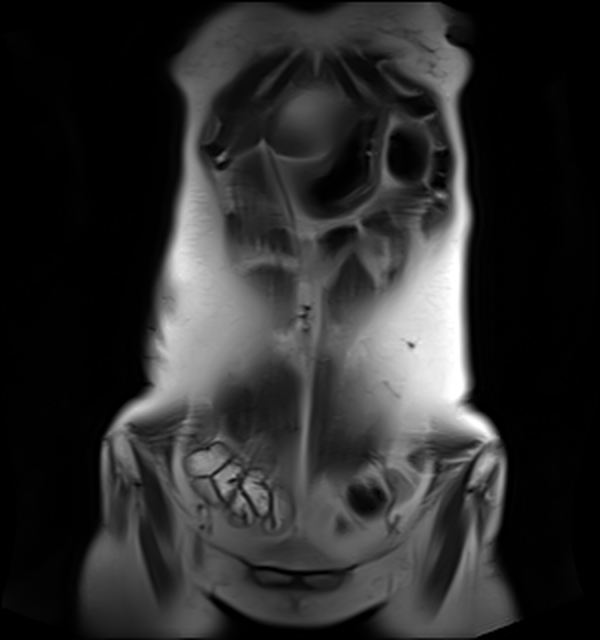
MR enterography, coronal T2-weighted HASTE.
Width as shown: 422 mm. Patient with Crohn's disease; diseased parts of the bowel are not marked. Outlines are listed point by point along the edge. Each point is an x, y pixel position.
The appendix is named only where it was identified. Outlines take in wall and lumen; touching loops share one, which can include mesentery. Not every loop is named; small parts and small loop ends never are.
{"stomach": "outline 378,108 387,112 387,123 379,154 379,181 373,195 357,209 337,219 310,215 300,199 302,190 298,184 302,176 312,164 334,151 338,140 364,112", "jejunum/ileum": "outline 196,432 211,434 214,440 223,442 244,460 253,458 265,464 269,470 267,483 289,492 293,500 293,521 275,533 266,533 257,527 234,527 221,503 208,503 200,497 182,469 188,440", "transverse colon": "outline 278,228 289,238 287,253 276,253 268,245 268,236; outline 336,226 353,226 357,233 347,243 336,247 331,253 326,253 318,242 328,230; outline 378,210 385,210 391,223 385,231 370,231 364,225 364,220; outline 396,128 411,128 427,142 425,173 413,183 400,181 388,171 388,138", "sigmoid colon": "outline 392,470 405,478 407,491 400,493 387,509 371,519 356,515 346,499 348,488 352,484 363,484 368,480 375,480 385,488 384,474"}